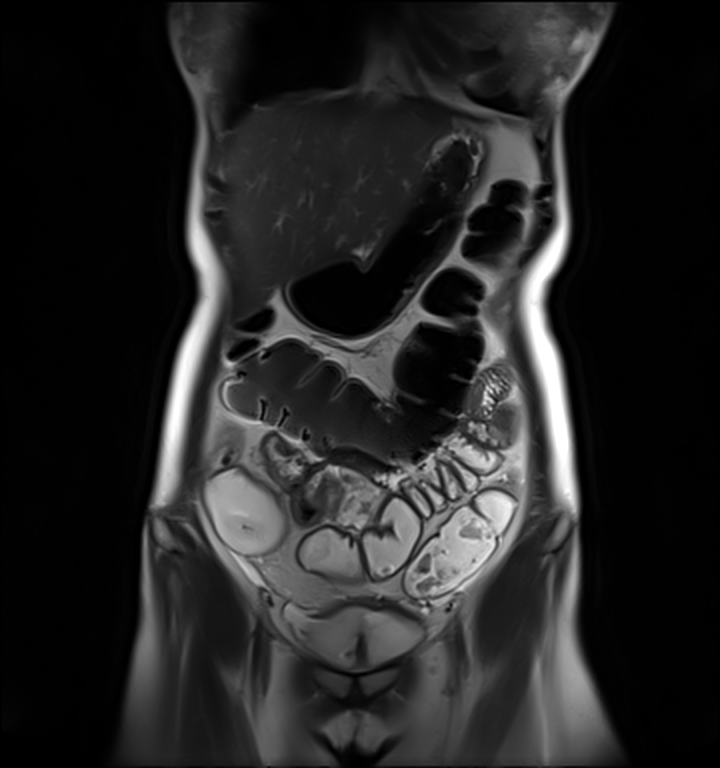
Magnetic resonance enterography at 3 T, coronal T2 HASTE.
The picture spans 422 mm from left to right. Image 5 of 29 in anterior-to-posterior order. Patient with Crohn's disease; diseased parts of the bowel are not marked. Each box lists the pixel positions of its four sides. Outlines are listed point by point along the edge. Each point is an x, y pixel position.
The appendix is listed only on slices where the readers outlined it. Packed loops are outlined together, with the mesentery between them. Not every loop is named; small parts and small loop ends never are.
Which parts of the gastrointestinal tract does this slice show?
Seen on this image: the stomach on both sides of the midline, the small intestine (jejunum and ileum) on both sides of the midline, the cecum on the patient's right, the ascending colon on the patient's right, the transverse colon on both sides of the midline and the sigmoid colon on the patient's left.
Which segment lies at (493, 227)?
Transverse colon.
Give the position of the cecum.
Box left=202, top=462, right=289, bottom=557.
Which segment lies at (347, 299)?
Stomach.
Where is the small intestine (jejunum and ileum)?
Outline (502, 360) (511, 362) (517, 375) (501, 405) (513, 406) (519, 416) (517, 435) (503, 452) (503, 465) (486, 475) (475, 491) (430, 517) (423, 524) (415, 549) (389, 579) (332, 583) (327, 577) (304, 571) (296, 563) (294, 550) (312, 526) (292, 519) (288, 490) (264, 473) (262, 436) (279, 432) (298, 448) (319, 452) (326, 460) (349, 456) (389, 468) (408, 456) (427, 452) (476, 399) (474, 380) (478, 374).